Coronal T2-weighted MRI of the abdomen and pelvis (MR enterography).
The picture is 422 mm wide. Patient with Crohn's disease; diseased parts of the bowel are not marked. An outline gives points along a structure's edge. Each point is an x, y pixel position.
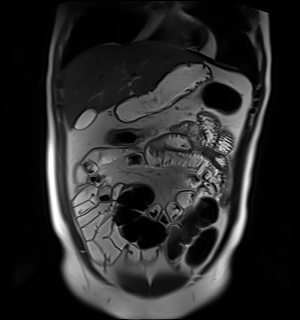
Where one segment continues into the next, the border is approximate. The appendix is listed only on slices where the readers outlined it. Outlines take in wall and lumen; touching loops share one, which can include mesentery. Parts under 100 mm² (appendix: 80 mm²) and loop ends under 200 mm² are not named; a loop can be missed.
The slice passes through the stomach on both sides of the midline, the small intestine (jejunum and ileum) on both sides of the midline, the transverse colon on both sides of the midline and the sigmoid colon on both sides of the midline.
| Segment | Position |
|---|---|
| stomach | outline 189,62 201,62 207,65 211,70 211,78 204,81 193,91 161,111 146,115 132,122 123,122 116,117 114,108 117,104 131,95 137,95 151,90 158,81 174,66 |
| small intestine (jejunum and ileum) | outline 93,148 107,148 116,155 116,158 111,162 100,165 99,171 109,178 112,184 119,182 125,184 120,190 114,204 111,217 112,224 116,227 119,235 124,241 136,246 140,251 142,249 150,250 153,246 158,246 163,242 163,248 158,253 157,258 154,261 141,261 135,264 129,263 125,259 124,250 110,265 101,266 91,259 87,251 85,240 76,222 71,200 77,193 77,188 73,178 74,168 76,164; outline 202,112 209,112 213,114 218,119 220,127 229,131 234,138 233,148 227,157 228,171 224,183 225,185 222,189 222,195 219,202 216,198 208,195 200,197 191,206 186,209 185,213 178,221 171,223 167,229 163,223 154,218 148,217 146,210 156,203 158,203 162,207 170,203 177,198 177,191 190,190 186,180 193,173 188,168 179,165 159,166 155,168 149,168 142,165 130,166 125,161 124,156 130,153 144,151 151,141 170,133 174,126 185,120 195,121 197,115 |
| transverse colon | outline 116,127 135,128 147,133 154,130 158,130 150,137 148,137 143,142 134,143 129,147 125,147 111,145 104,142 104,138 107,132 110,129; outline 214,81 230,85 241,95 241,104 236,111 230,114 224,114 219,110 212,107 207,107 204,104 201,97 201,90 206,84 |
| sigmoid colon | outline 132,182 148,184 154,194 151,205 142,212 147,218 156,220 166,229 166,236 158,245 142,248 132,244 120,235 117,227 112,222 118,196 121,190; outline 202,197 213,198 218,204 218,220 216,223 210,226 215,227 218,231 215,244 203,263 196,267 191,267 185,262 185,255 188,247 197,237 193,236 188,243 182,246 182,250 177,262 171,264 167,260 168,229 172,224 179,223 |